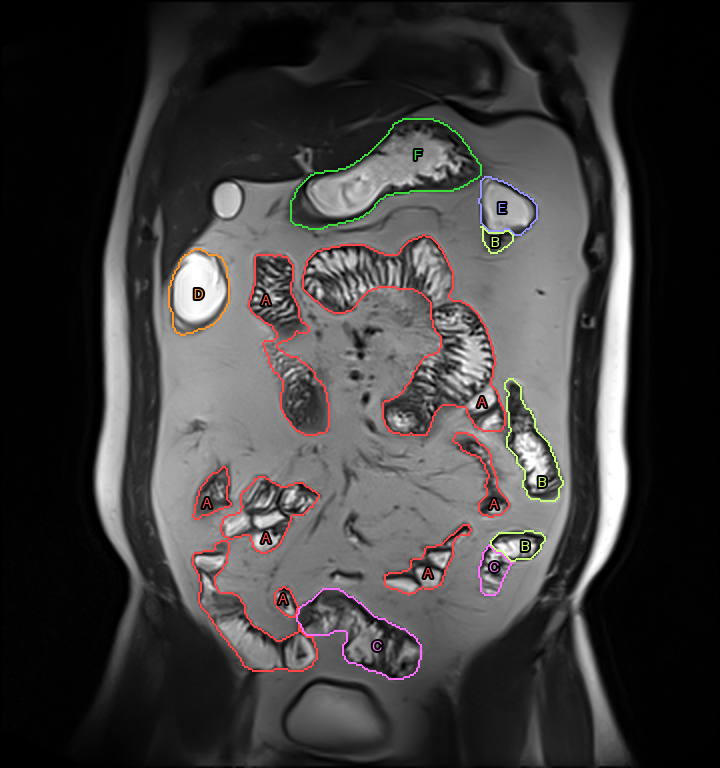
Coronal T2-weighted single-shot (HASTE) MR enterography, with regions outlined and lettered.
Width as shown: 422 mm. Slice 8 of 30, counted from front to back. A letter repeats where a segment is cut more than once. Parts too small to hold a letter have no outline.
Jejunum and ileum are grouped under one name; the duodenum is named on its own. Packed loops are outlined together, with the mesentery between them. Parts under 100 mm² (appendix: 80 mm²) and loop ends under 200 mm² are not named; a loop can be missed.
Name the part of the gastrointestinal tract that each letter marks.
A: small intestine
B: descending colon
C: sigmoid colon
D: ascending colon
E: transverse colon
F: stomach